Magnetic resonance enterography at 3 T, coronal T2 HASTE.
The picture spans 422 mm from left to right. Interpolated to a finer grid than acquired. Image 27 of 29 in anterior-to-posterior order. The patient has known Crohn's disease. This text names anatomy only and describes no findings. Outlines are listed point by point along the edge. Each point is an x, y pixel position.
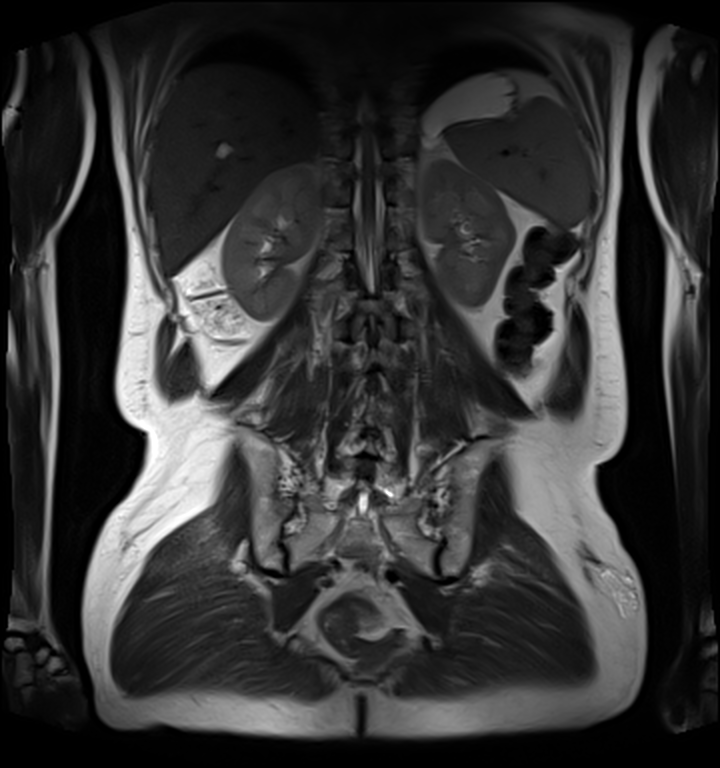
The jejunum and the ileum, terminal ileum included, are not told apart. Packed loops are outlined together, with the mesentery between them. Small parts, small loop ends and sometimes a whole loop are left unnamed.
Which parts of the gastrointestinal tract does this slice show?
Seen on this image: the stomach on the patient's left, the ascending colon on the patient's right, the descending colon on the patient's left and the rectum.
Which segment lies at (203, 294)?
Ascending colon.
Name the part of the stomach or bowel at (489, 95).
Stomach.
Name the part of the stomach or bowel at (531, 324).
Descending colon.
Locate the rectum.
Outline (348, 590) (369, 598) (385, 618) (381, 629) (358, 629) (356, 638) (381, 640) (388, 630) (399, 630) (405, 636) (391, 657) (365, 673) (356, 667) (359, 657) (344, 657) (338, 653) (316, 627) (316, 612) (326, 602).